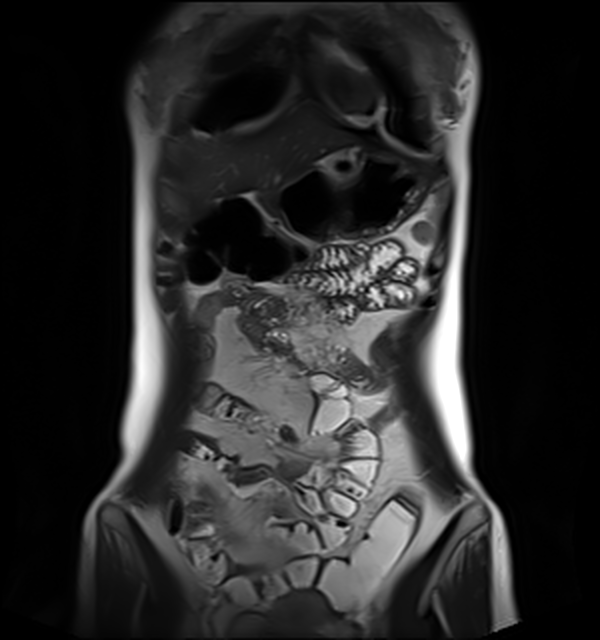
Coronal T2-weighted MRI of the abdomen and pelvis (MR enterography).
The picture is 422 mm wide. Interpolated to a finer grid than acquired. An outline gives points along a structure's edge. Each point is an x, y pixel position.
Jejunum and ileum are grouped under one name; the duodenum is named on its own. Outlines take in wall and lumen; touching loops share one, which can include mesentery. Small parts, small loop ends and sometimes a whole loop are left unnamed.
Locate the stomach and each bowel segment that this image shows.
The stomach is seen at outline 370,148 403,150 410,160 419,162 429,178 421,205 381,239 316,241 288,231 258,201 262,190 277,190 296,176 309,172 316,164 330,176 349,180 364,167 362,156.
The small intestine lies in 3 separate regions: outline 386,238 399,240 405,248 405,255 415,258 419,264 413,303 399,309 388,307 360,311 353,323 338,323 310,309 301,321 287,328 298,356 314,346 341,344 364,364 370,363 370,344 382,332 389,332 391,365 387,370 387,385 371,395 358,393 355,389 349,392 353,406 351,415 362,424 367,424 368,418 382,406 389,404 397,410 397,417 379,434 381,465 373,489 351,518 353,529 349,539 323,556 313,587 294,589 271,603 262,601 251,607 236,605 217,587 202,579 180,547 186,529 186,504 209,504 217,547 236,564 257,566 266,572 279,572 298,552 285,541 270,537 264,529 264,520 272,514 281,516 286,522 309,522 310,518 289,497 276,497 267,491 258,491 247,499 236,497 224,474 211,461 196,459 180,451 182,436 190,430 205,434 215,440 222,454 239,456 242,466 277,466 282,460 297,460 335,468 342,454 340,442 331,435 308,433 314,411 314,396 308,387 308,378 294,375 287,361 252,345 238,327 238,316 242,313 239,305 228,305 213,318 209,331 215,340 215,355 211,361 198,359 192,341 198,300 228,284 241,282 281,296 294,306 303,306 314,297 314,292 286,283 284,278 305,268 318,248 328,244 353,244 360,240 377,242; outline 204,382 215,382 226,392 251,404 261,416 259,423 248,427 202,413 196,407 196,396; outline 284,424 293,428 297,436 297,443 290,445 280,439 278,428.
The cecum lies at outline 176,496 185,500 185,529 179,543 170,539 172,500.
The transverse colon appears in 2 parts: outline 234,196 247,198 263,214 274,232 303,244 309,250 307,263 292,267 279,281 252,281 225,267 217,279 207,285 188,281 180,267 186,230 206,208; outline 340,158 345,158 353,164 353,169 345,175 340,175 336,171 336,162.
The descending colon occupies outline 402,482 413,484 425,496 425,511 421,515 416,515 396,499 398,486.
The sigmoid colon lies at outline 392,494 416,516 423,514 421,525 371,603 353,613 338,613 314,587 320,564 324,558 347,556 364,537 372,516.